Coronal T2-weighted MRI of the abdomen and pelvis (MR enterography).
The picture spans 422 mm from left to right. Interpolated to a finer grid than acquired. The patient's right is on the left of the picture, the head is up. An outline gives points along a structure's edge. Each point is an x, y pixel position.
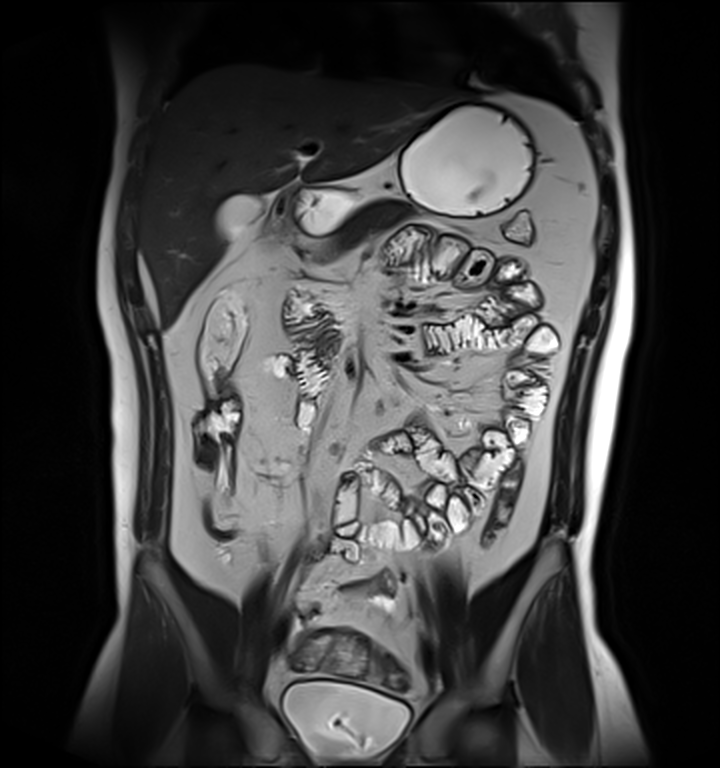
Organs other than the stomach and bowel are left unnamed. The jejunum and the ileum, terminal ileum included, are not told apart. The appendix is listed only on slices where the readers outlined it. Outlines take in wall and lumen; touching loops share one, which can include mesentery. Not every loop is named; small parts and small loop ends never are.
Seen on this image: the stomach on both sides of the midline, the duodenum to the right of the midline, the small bowel on both sides of the midline, the appendix to the right of the midline, the cecum to the right of the midline, the ascending colon to the right of the midline, the transverse colon on both sides of the midline, the descending colon to the left of the midline and the sigmoid colon.
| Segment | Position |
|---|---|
| stomach | outline 304,184 359,188 363,194 361,207 341,229 321,239 304,235 290,215 290,204; outline 466,100 499,104 525,124 537,152 537,173 521,199 503,211 473,219 442,217 406,199 398,179 398,156 428,118 454,102 |
| duodenum | outline 292,182 303,184 289,204 291,221 301,233 283,237 262,237 260,226 276,192 284,186 287,188 |
| small bowel | outline 226,438 235,442 237,452 237,513 229,529 218,529 212,513 212,472 218,459 218,448; outline 294,288 315,294 315,305 322,312 333,312 335,327 343,336 343,349 329,362 325,387 315,396 317,409 313,414 313,425 307,431 298,429 294,423 300,378 280,379 266,373 266,360 278,352 293,360 300,350 312,351 301,339 288,339 280,327 280,306; outline 314,606 319,606 321,613 310,619 297,637 292,637 290,626 296,616 302,610; outline 406,224 429,224 438,236 455,234 472,246 493,252 496,258 521,258 527,264 525,279 535,282 545,298 543,307 527,313 555,328 561,349 549,358 549,399 545,409 533,424 527,443 513,448 515,455 509,460 509,467 501,470 499,481 485,492 483,507 473,516 469,529 459,535 452,533 443,551 432,551 424,545 419,551 402,553 358,541 359,561 354,563 330,547 338,537 332,531 332,506 340,474 354,469 370,438 397,432 400,426 421,426 435,432 443,449 451,450 456,458 472,446 481,446 484,428 502,427 500,412 512,403 502,397 502,380 510,371 508,358 524,349 520,345 513,349 426,353 420,333 422,322 449,324 466,314 475,316 484,298 499,298 500,292 492,293 485,283 458,291 451,277 439,275 431,283 420,283 410,277 407,265 392,267 378,261 382,244, excluding the area inside outline 378,454 415,458 419,462 419,471 433,476 419,484 417,491 421,499 404,497 404,488 393,473 372,467 and outline 362,482 369,484 369,491 378,502 401,516 401,523 391,519 378,519 369,525 360,523; outline 382,570 389,570 395,576 395,609 382,611 367,595 342,591 344,584 365,580 |
| appendix | outline 206,496 211,500 213,525 218,530 233,530 235,528 237,530 235,539 214,541 204,531 204,526 202,525 202,500 |
| cecum | outline 204,432 213,432 213,437 219,442 211,473 200,469 192,459 192,436 199,438 |
| ascending colon | outline 208,334 239,336 243,340 241,357 231,374 243,398 243,423 237,441 226,437 220,443 213,431 194,437 190,429 194,412 204,407 204,396 194,373 194,348 196,338 |
| transverse colon | outline 222,288 233,288 245,304 249,316 249,337 245,341 239,335 198,335 204,312; outline 522,208 529,210 537,228 537,241 529,247 510,243 498,229 |
| descending colon | outline 514,456 525,462 519,501 507,525 497,532 499,535 493,545 484,551 480,547 480,534 490,513 492,496 502,470 510,467 |
| sigmoid colon | outline 320,624 351,626 387,646 409,668 411,689 398,695 369,681 352,681 323,671 290,673 284,656 296,647 302,630 |